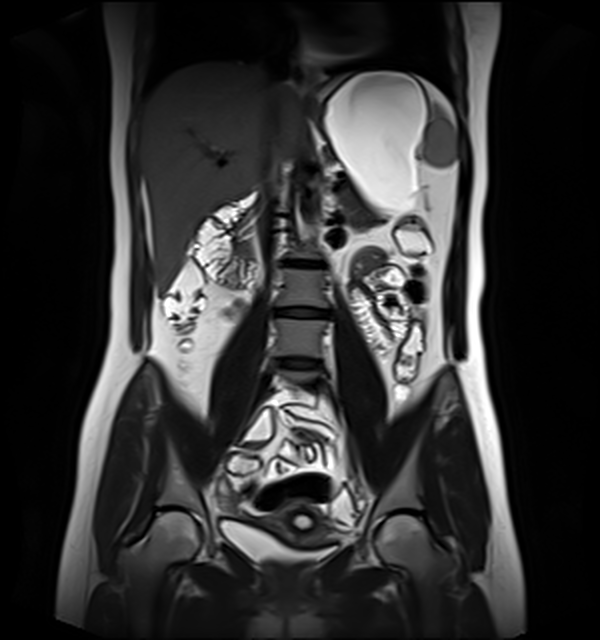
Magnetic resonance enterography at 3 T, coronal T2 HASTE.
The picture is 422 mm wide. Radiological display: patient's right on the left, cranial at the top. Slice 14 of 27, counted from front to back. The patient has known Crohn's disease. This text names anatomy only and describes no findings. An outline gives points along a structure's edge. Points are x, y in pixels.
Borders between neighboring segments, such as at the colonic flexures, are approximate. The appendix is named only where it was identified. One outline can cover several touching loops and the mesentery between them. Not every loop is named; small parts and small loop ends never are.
{"stomach": "outline 376,68 395,68 413,74 423,84 429,98 429,121 423,141 417,148 421,187 413,207 395,217 378,217 362,203 318,129 318,118 326,96 350,74", "duodenum": "outline 252,188 259,190 259,197 233,234 233,245 236,254 246,258 253,256 257,260 259,277 251,291 232,291 206,275 190,255 190,242 200,224 218,206 245,196", "small bowel": "outline 218,478 227,482 227,487 235,496 237,509 233,513 222,513 218,509 218,500 214,495 214,482; outline 278,386 287,386 298,396 309,394 317,398 317,417 337,436 337,461 333,469 304,465 289,477 264,479 266,464 276,455 280,442 284,438 298,441 270,405 270,398; outline 370,244 383,248 390,262 409,272 401,290 411,306 409,327 405,337 383,357 376,355 366,343 348,299 350,260 356,250", "ascending colon": "outline 188,256 205,272 203,293 207,296 207,305 189,336 193,340 193,347 184,355 176,347 178,336 166,321 160,309 160,300", "transverse colon": "outline 408,214 415,214 425,222 435,246 431,255 419,260 425,268 423,281 427,286 427,301 421,305 414,305 404,293 406,282 412,279 408,271 410,262 398,251 390,235 394,224", "descending colon": "outline 414,310 423,310 425,314 425,351 419,358 415,379 409,383 396,383 392,366 396,361 396,350 408,333", "sigmoid colon": "outline 234,452 255,454 256,456 259,456 263,462 263,467 249,482 257,488 257,493 249,500 252,504 260,497 260,494 270,482 277,482 278,480 283,480 284,478 289,478 294,474 301,474 302,472 319,472 320,474 327,474 331,478 331,481 333,482 333,489 331,490 332,494 335,494 342,486 349,488 349,491 353,496 355,511 359,516 355,525 348,527 347,525 336,523 328,513 327,503 314,503 303,497 290,497 289,499 284,499 275,509 270,509 269,511 262,511 255,505 252,505 249,501 238,503 236,501 236,496 228,487 228,482 223,477 220,477 226,473 226,462; outline 264,406 271,406 275,410 273,439 261,449 240,447 242,434"}